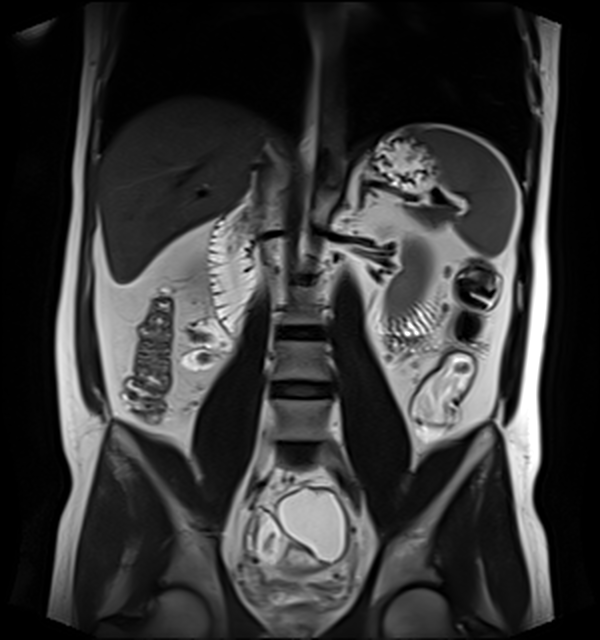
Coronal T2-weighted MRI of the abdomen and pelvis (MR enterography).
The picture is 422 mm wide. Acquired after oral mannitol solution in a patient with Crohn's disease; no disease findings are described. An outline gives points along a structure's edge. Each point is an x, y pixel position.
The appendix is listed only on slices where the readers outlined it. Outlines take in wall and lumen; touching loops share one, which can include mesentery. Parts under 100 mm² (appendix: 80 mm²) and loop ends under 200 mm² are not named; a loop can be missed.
The slice passes through the stomach on the left side, the duodenum on the right side, the small intestine on both sides, the cecum on the right side, the ascending colon on the right side, the descending colon on the left side and the sigmoid colon.
The stomach lies at outline 392,132 415,136 433,156 433,173 427,185 417,193 402,193 388,187 368,165 370,150 376,140.
The duodenum occupies outline 242,202 249,202 255,210 253,259 257,287 243,312 241,333 232,337 226,333 224,324 212,315 206,275 206,244 216,220.
Small intestine, 3 separate parts: outline 208,316 215,316 223,324 223,329 231,340 231,347 222,351 209,369 188,371 182,367 180,358 196,344 184,329 184,324 188,320; outline 260,508 273,514 277,527 286,538 321,563 311,571 294,573 281,565 266,563 253,551 246,549 244,540 248,524; outline 422,300 441,300 447,304 447,313 435,332 441,345 427,353 390,353 378,333 378,316 403,314.
The cecum lies at outline 130,398 161,398 165,402 161,419 157,423 144,421 141,415 130,411.
The ascending colon is seen at outline 162,286 171,290 175,302 171,352 173,385 163,397 124,399 122,382 130,373 134,359 136,324 144,317 150,300.
The descending colon is seen at outline 468,258 491,262 503,278 499,301 483,320 479,347 475,352 475,381 461,402 453,423 439,415 412,419 408,413 410,396 424,374 436,365 450,341 452,318 460,309 452,293 452,282.
The sigmoid colon appears in 2 parts: outline 302,484 329,486 347,512 347,549 335,563 318,561 309,551 286,537 274,519 276,502; outline 434,416 445,418 451,425 437,439 426,443 416,437 414,420 429,420.